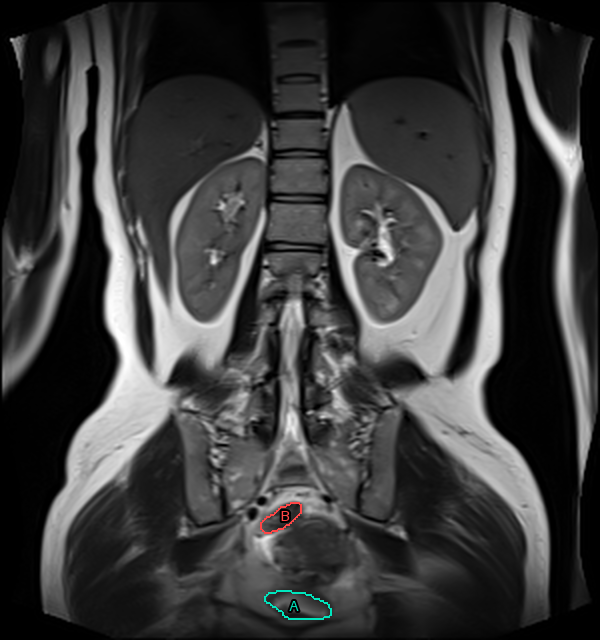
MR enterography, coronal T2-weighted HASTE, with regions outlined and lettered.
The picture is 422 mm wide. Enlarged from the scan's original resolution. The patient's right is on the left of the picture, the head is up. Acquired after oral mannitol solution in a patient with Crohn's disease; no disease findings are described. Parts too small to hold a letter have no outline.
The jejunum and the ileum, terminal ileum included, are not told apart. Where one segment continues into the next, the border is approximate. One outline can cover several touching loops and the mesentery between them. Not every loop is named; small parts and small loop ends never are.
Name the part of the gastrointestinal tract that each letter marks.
A: rectum
B: sigmoid colon